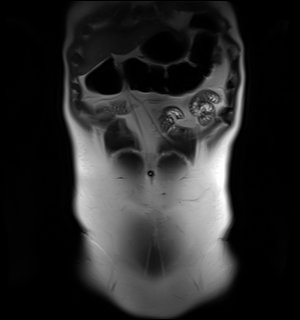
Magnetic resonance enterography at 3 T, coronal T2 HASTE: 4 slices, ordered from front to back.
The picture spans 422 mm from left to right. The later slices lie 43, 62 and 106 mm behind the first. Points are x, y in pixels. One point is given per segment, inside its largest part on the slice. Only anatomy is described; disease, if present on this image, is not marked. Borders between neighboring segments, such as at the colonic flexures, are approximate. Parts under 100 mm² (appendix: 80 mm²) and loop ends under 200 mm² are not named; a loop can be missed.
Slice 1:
Stomach (164, 44), jejunum/ileum (206, 106), transverse colon (183, 78).
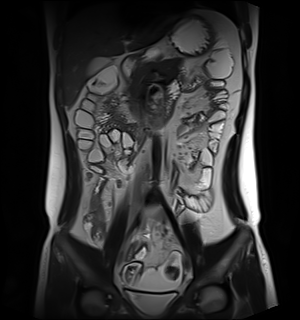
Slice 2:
Stomach (193, 37), duodenum (174, 90), jejunum/ileum (116, 135), ascending colon (84, 118), transverse colon (106, 80), descending colon (220, 65), sigmoid colon (167, 278).
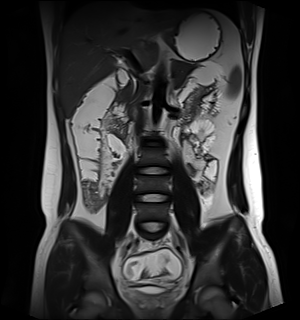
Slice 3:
Stomach (197, 37), duodenum (119, 109), jejunum/ileum (211, 175), appendix (106, 194), cecum (91, 202), ascending colon (85, 126), transverse colon (109, 86), descending colon (205, 75), sigmoid colon (156, 262), rectum (175, 274).
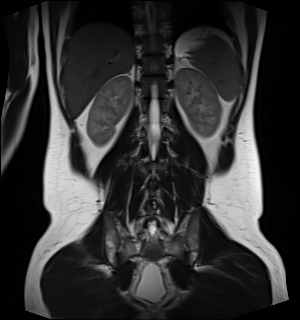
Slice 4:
Stomach (184, 46), rectum (151, 287).
In order along the tract: stomach on slices 1, 2, 3 and 4; duodenum on slices 2 and 3; jejunum/ileum on slices 1, 2 and 3; appendix on slice 3; cecum on slice 3; ascending colon on slices 2 and 3; transverse colon on slices 1, 2 and 3; descending colon on slices 2 and 3; sigmoid colon on slices 2 and 3; rectum on slices 3 and 4.